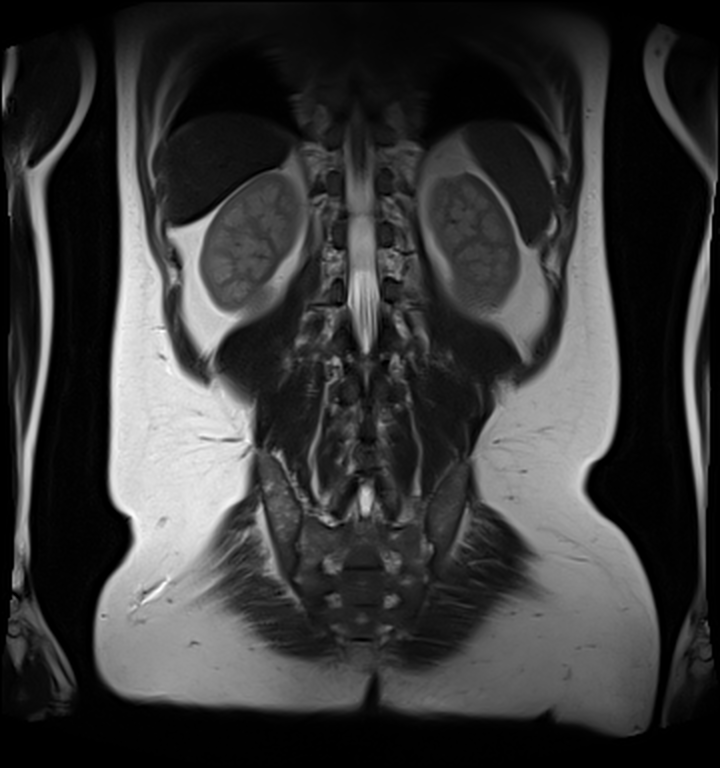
MR enterography, coronal T2-weighted HASTE.
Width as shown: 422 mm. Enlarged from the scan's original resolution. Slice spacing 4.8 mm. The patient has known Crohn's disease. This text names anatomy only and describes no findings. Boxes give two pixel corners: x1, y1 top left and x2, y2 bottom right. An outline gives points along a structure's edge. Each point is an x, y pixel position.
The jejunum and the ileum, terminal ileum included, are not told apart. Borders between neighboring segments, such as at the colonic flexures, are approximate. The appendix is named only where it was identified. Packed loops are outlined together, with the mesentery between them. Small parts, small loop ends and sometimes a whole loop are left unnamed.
This image shows no part of the stomach, small intestine, colon or rectum.